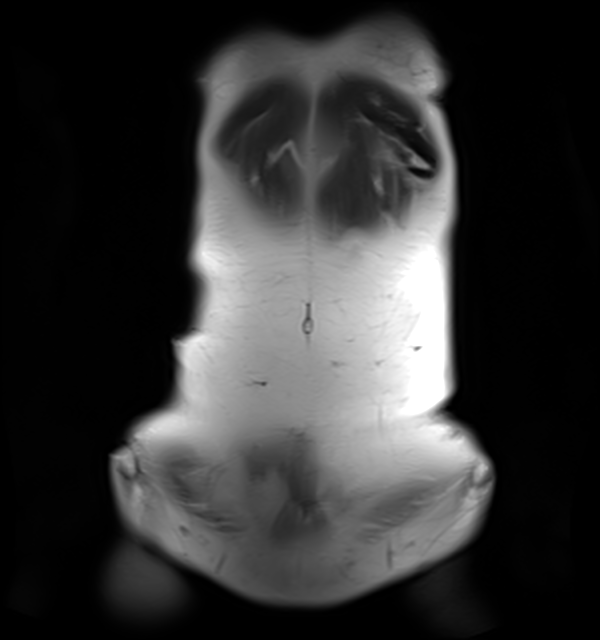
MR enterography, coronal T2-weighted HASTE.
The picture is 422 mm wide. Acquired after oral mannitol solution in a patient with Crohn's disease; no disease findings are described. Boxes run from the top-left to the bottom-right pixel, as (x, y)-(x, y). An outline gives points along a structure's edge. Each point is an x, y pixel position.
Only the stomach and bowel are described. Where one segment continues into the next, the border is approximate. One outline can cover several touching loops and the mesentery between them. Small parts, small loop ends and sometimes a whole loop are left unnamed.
No stomach, small bowel, colon or rectum is identified on this slice.